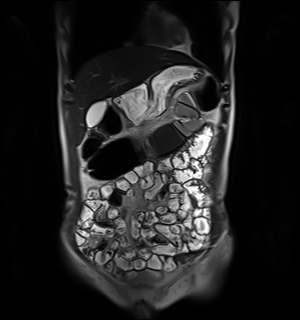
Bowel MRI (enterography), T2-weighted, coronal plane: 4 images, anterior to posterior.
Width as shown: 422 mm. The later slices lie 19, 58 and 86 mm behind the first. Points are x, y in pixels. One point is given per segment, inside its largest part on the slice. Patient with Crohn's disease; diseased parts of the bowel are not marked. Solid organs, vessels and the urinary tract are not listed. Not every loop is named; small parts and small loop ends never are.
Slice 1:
Stomach (144, 102), small bowel (203, 137), transverse colon (106, 160), sigmoid colon (183, 258).
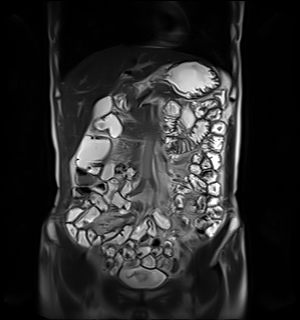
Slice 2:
Stomach (191, 79), duodenum (171, 108), small bowel (215, 159), cecum (79, 201), ascending colon (84, 180), transverse colon (94, 154), descending colon (223, 97), sigmoid colon (200, 232).
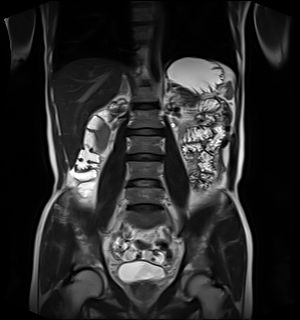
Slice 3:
Stomach (200, 76), duodenum (115, 104), small bowel (220, 131), ascending colon (84, 170), descending colon (221, 169), sigmoid colon (163, 246).
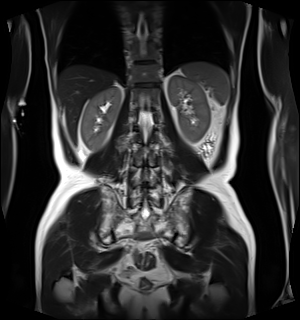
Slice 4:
Small bowel (206, 149), sigmoid colon (138, 257), rectum (150, 263).
Course from stomach to rectum: stomach on slices 1, 2 and 3; duodenum on slices 2 and 3; small bowel on slices 1, 2, 3 and 4; cecum on slice 2; ascending colon on slices 2 and 3; transverse colon on slices 1 and 2; descending colon on slices 2 and 3; sigmoid colon on slices 1, 2, 3 and 4; rectum on slice 4.